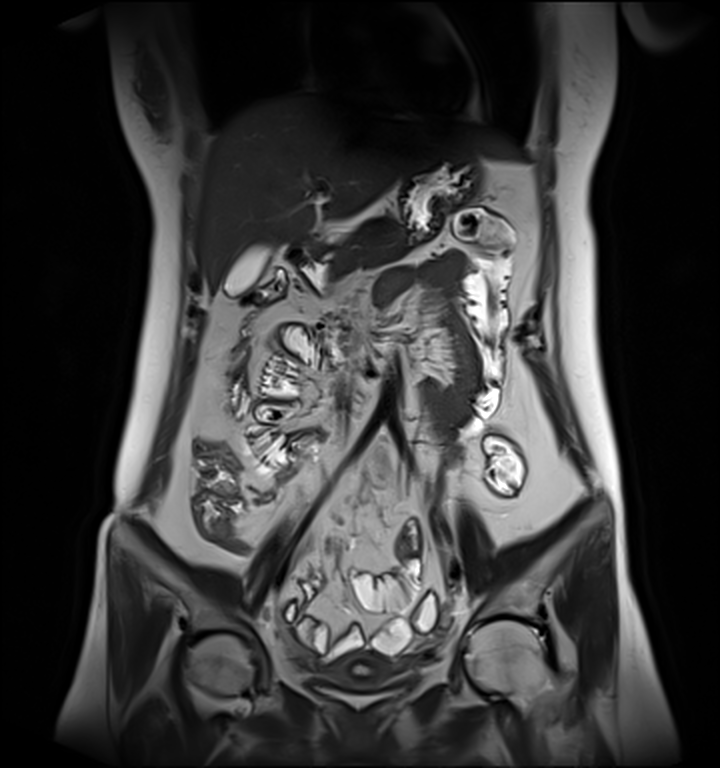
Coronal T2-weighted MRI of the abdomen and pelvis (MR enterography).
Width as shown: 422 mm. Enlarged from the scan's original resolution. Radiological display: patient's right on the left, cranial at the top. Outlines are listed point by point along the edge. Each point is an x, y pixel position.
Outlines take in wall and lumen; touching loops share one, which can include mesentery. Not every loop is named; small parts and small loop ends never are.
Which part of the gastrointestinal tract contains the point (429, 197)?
Stomach.
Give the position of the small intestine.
Outline (282, 322) (308, 326) (325, 322) (341, 326) (347, 333) (343, 344) (345, 363) (335, 371) (306, 369) (301, 382) (301, 411) (281, 424) (284, 432) (325, 430) (327, 437) (319, 459) (304, 461) (291, 479) (276, 483) (273, 477) (256, 471) (256, 460) (244, 441) (244, 422) (236, 421) (226, 411) (226, 402) (230, 384) (242, 374) (249, 389) (256, 391) (262, 366) (270, 355) (266, 338); outline (412, 516) (421, 526) (423, 571) (421, 597) (409, 614) (409, 623) (415, 632) (409, 647) (395, 657) (384, 657) (366, 647) (326, 661) (300, 645) (292, 637) (290, 626) (280, 610) (290, 598) (302, 597) (298, 580) (306, 575) (312, 564) (323, 570) (325, 585) (307, 604) (305, 611) (325, 622) (332, 638) (337, 638) (352, 622) (361, 624) (366, 636) (371, 636) (386, 623) (388, 616) (385, 613) (370, 613) (358, 605) (348, 583) (348, 570) (357, 568) (381, 574) (397, 566) (394, 542) (402, 524); outline (446, 250) (465, 254) (471, 264) (471, 273) (457, 288) (453, 301) (481, 348) (485, 384) (473, 394) (471, 409) (475, 415) (459, 434) (463, 459) (451, 467) (442, 459) (442, 446) (432, 433) (430, 416) (418, 389) (424, 378) (435, 378) (442, 386) (449, 386) (456, 367) (448, 332) (424, 321) (418, 311) (418, 302) (428, 288) (408, 291) (399, 305) (383, 315) (372, 303) (372, 288) (384, 270) (396, 264) (409, 264) (419, 270) (424, 260).
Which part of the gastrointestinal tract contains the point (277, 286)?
Transverse colon.
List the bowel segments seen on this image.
Seen on this image: the stomach on both sides of the midline, the small intestine on both sides of the midline, the appendix to the right of the midline, the cecum to the right of the midline, the ascending colon to the right of the midline, the transverse colon on both sides of the midline, the descending colon to the left of the midline and the sigmoid colon to the left of the midline.